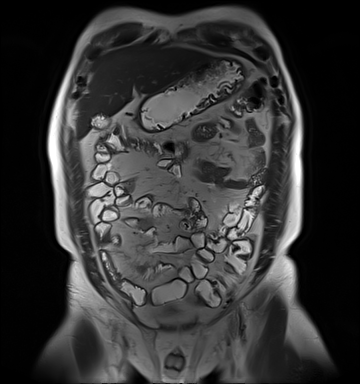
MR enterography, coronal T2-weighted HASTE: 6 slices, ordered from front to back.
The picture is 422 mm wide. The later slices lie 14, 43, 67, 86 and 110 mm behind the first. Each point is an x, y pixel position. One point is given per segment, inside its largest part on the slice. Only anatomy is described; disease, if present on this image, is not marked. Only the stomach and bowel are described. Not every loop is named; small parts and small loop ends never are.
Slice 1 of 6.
Stomach (195, 93), small bowel (92, 191), transverse colon (119, 140), sigmoid colon (208, 293).
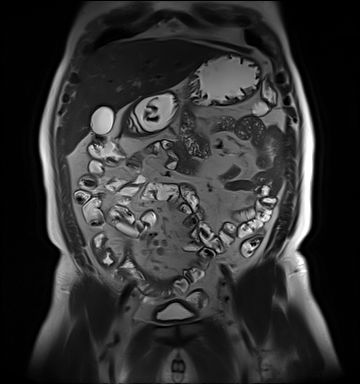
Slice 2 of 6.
Stomach (227, 79), small bowel (266, 216), transverse colon (104, 148), sigmoid colon (248, 248).
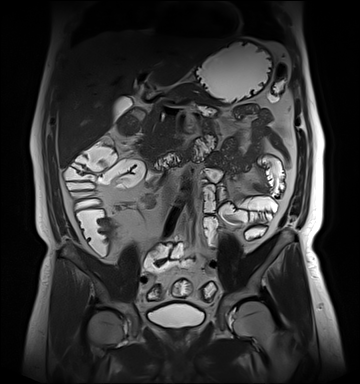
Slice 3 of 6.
Stomach (240, 70), duodenum (199, 148), small bowel (273, 205), cecum (100, 244), ascending colon (81, 187), transverse colon (103, 155), sigmoid colon (182, 288).
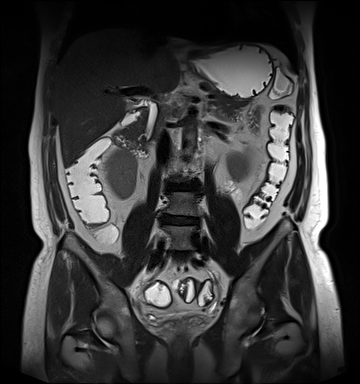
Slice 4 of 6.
Stomach (242, 72), duodenum (120, 139), small bowel (253, 118), cecum (107, 233), ascending colon (85, 188), transverse colon (283, 86), descending colon (281, 117), sigmoid colon (189, 288), rectum (182, 334).
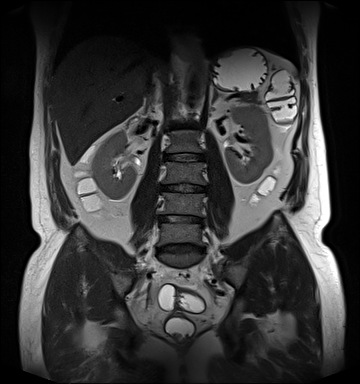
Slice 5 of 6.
Stomach (243, 69), ascending colon (86, 189), transverse colon (281, 79), descending colon (283, 104), sigmoid colon (167, 293), rectum (180, 327).
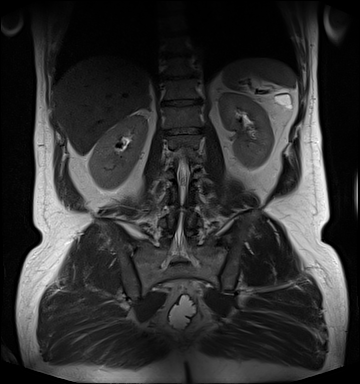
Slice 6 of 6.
Descending colon (285, 101), rectum (180, 315).
In order along the tract: stomach on slices 1, 2, 3, 4 and 5; duodenum on slices 3 and 4; small bowel on slices 1, 2, 3 and 4; cecum on slices 3 and 4; ascending colon on slices 3, 4 and 5; transverse colon on slices 1, 2, 3, 4 and 5; descending colon on slices 4, 5 and 6; sigmoid colon on slices 1, 2, 3, 4 and 5; rectum on slices 4, 5 and 6.